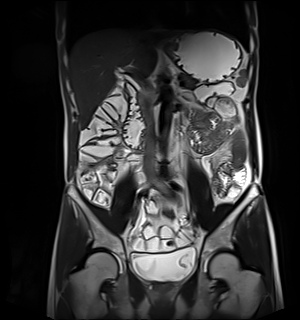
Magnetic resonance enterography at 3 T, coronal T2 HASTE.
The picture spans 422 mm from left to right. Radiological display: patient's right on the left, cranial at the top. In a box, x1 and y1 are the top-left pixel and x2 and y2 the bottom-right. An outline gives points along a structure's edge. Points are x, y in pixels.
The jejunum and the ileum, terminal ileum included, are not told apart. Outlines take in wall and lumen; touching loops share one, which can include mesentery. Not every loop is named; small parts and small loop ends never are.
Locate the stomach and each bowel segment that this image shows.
Seen on this image: the stomach, the duodenum on the right side, the small intestine on both sides, the cecum on the right side, the ascending colon on the right side, the descending colon on the left side and the sigmoid colon.
The stomach occupies box x1=171 y1=30 x2=242 y2=84.
The duodenum occupies outline 126,81 129,81 133,84 137,90 137,101 146,124 143,132 144,148 142,150 135,150 131,148 125,143 121,135 122,126 126,121 129,109 128,96 124,91.
The small intestine appears in 3 parts: outline 120,134 127,146 142,154 142,173 137,174 126,165 124,159 117,158 115,160 117,162 117,174 113,181 111,202 109,204 110,206 111,205 107,208 104,208 93,202 88,201 84,197 79,185 79,176 85,171 93,172 98,163 101,163 103,160 115,153 116,146 122,142; outline 150,197 152,197 153,200 158,203 157,209 159,215 152,216 146,212 145,221 156,228 161,225 166,225 176,231 180,226 179,219 182,217 183,213 185,213 187,221 194,230 194,240 191,244 173,250 171,252 157,253 146,253 135,250 128,244 128,234 138,218 140,203 142,200 144,200 148,204; outline 192,110 215,112 222,119 233,123 236,128 240,129 243,133 244,148 246,153 244,161 246,169 245,181 242,186 233,182 231,183 221,197 218,197 213,193 211,189 211,180 214,177 214,167 217,167 220,163 230,157 233,136 227,136 224,143 210,156 206,154 202,155 193,150 189,145 189,139 186,133 186,129 189,123 188,115.
Cecum: outline 85,162 92,162 95,165 95,168 93,170 85,170 80,173 81,172 79,170 79,166.
The ascending colon occupies outline 118,80 123,82 123,93 128,100 128,109 124,123 122,121 117,126 114,126 114,128 118,131 121,142 115,146 115,150 112,155 100,160 96,165 92,161 85,161 78,166 78,151 80,147 79,134 86,126 91,114 110,93.
The descending colon lies at outline 225,80 232,81 234,84 234,91 229,96 233,100 237,108 238,121 222,118 213,109 202,104 199,105 194,97 194,89 200,84 218,84.
The sigmoid colon lies in 3 separate regions: box x1=161 y1=209 x2=174 y2=220; box x1=200 y1=155 x2=213 y2=178; outline 233,183 239,186 241,190 232,202 224,201 221,198 225,194 227,188.